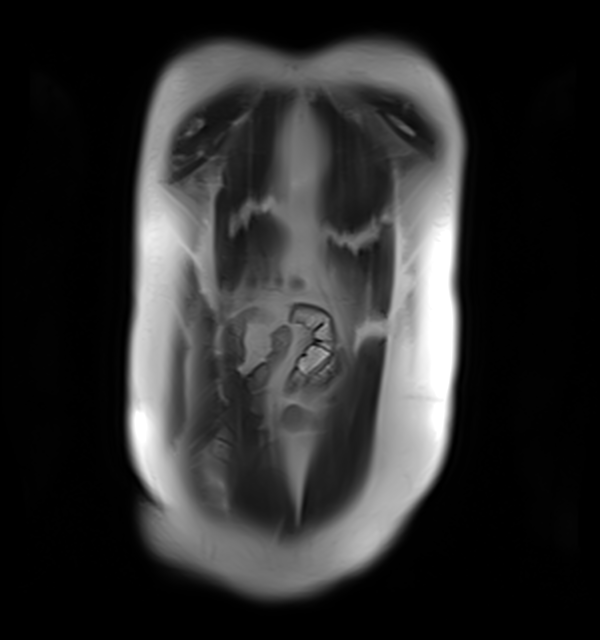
Magnetic resonance enterography at 3 T, coronal T2 HASTE.
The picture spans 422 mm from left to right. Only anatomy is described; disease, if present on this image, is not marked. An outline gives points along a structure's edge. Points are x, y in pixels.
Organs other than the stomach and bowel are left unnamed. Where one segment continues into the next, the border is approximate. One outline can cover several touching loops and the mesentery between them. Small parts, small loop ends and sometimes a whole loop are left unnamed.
This slice shows the jejunum/ileum on both sides of the midline.
{"jejunum/ileum": "outline (246, 306) (257, 306) (265, 317) (256, 317) (245, 322) (245, 355) (243, 361) (235, 366) (235, 371) (242, 378) (258, 364) (268, 361) (272, 351) (272, 332) (276, 328) (287, 326) (291, 330) (291, 343) (285, 355) (271, 364) (269, 379) (261, 390) (261, 421) (251, 435) (244, 431) (244, 418) (240, 408) (226, 393) (226, 376) (220, 363) (224, 357) (224, 330); outline (288, 406) (299, 406) (307, 414) (303, 427) (288, 429) (280, 423) (280, 416); outline (298, 302) (319, 306) (333, 318) (335, 353) (339, 356) (341, 369) (321, 389) (304, 387) (295, 393) (286, 393) (284, 386) (288, 374) (296, 358) (312, 341) (309, 329) (288, 319) (290, 308)"}